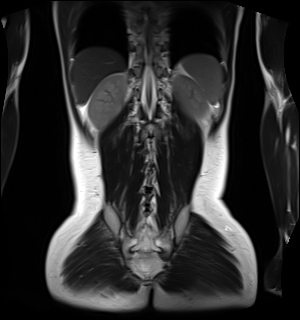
Coronal T2-weighted MRI of the abdomen and pelvis (MR enterography).
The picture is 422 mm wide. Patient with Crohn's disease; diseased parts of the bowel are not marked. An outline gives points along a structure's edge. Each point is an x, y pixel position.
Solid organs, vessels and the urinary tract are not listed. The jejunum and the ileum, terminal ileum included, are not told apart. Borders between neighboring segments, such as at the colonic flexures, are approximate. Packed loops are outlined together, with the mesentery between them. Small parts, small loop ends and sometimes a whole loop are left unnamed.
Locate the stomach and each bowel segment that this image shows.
This slice shows the rectum.
The rectum is seen at outline 142,259 149,259 152,263 152,269 148,274 143,273 137,267 138,262.